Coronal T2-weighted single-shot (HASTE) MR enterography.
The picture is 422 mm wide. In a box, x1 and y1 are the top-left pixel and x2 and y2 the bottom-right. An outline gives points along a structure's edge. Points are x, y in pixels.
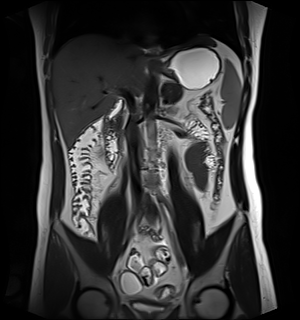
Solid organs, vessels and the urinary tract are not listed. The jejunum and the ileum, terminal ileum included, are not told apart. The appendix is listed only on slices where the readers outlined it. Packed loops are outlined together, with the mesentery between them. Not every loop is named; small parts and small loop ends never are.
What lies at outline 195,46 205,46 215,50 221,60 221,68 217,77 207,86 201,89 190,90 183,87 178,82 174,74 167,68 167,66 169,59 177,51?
Stomach.
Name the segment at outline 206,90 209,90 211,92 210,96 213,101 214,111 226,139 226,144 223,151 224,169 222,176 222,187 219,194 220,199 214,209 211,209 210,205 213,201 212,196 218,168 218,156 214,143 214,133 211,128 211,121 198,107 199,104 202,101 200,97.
Descending colon.
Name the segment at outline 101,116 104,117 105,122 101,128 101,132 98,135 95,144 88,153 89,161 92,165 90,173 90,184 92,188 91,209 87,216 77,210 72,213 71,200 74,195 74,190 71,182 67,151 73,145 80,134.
Ascending colon.
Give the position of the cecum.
Box x1=71 y1=211 x2=92 y2=234.
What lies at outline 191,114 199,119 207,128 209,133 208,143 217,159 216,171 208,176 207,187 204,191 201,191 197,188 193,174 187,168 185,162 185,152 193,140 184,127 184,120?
Small bowel.
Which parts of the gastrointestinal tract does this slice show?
Seen on this image: the stomach to the left of the midline, the duodenum to the right of the midline, the small bowel on both sides of the midline, the cecum to the right of the midline, the ascending colon to the right of the midline, the descending colon to the left of the midline and the sigmoid colon.